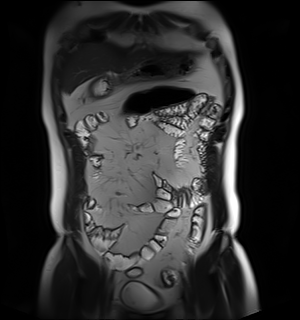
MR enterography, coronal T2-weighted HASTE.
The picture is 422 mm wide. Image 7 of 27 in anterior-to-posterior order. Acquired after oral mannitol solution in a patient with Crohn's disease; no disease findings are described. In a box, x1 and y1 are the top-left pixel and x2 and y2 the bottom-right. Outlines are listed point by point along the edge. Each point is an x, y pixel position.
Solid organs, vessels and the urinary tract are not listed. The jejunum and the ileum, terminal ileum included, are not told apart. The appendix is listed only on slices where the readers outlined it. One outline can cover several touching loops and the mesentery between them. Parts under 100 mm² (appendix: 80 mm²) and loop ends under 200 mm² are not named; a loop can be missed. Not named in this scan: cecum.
This slice shows the stomach on both sides of the midline, the small intestine (jejunum and ileum) on both sides of the midline, the transverse colon on both sides of the midline, the descending colon on the patient's left and the sigmoid colon.
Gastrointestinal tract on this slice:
- Stomach: outline 178,52 189,52 193,57 193,68 186,75 177,78 119,85 111,91 109,95 102,98 93,97 88,90 89,84 101,76 116,76 121,73 127,72 144,60 152,59 168,53
- Small intestine (jejunum and ileum): outline 96,111 104,111 108,115 109,119 105,123 99,122 97,128 90,133 95,139 93,152 103,155 99,168 101,174 97,178 94,178 93,174 96,170 89,160 89,157 83,153 79,145 79,140 75,133 75,126 78,120 82,119 88,113 94,113; outline 153,171 161,178 165,179 175,189 181,187 189,188 193,178 203,177 205,179 207,193 200,203 191,208 183,207 181,209 180,215 167,233 165,245 151,259 145,260 141,258 124,271 111,269 92,246 84,230 82,203 87,200 88,195 91,198 95,199 97,205 101,208 101,210 94,208 88,209 87,211 91,215 97,226 105,228 103,230 103,236 106,239 117,238 109,249 111,252 120,253 126,256 133,252 137,252 142,246 147,244 148,241 153,237 157,227 164,218 162,213 155,211 151,213 144,213 135,211 131,208 131,206 137,206 145,202 152,202 155,198 156,186 152,176; outline 198,93 206,93 210,96 213,96 214,101 221,106 221,112 216,121 207,152 206,172 204,174 200,171 200,159 196,149 199,139 194,135 195,131 199,127 197,117 185,130 185,146 183,152 187,158 187,163 182,168 178,168 175,165 173,149 176,139 173,136 164,132 150,119 140,118 136,125 132,128 130,128 125,121 126,117 147,115 156,110 190,101
- Transverse colon: outline 156,85 191,88 195,91 195,95 190,100 152,110 147,114 126,116 120,113 123,103 131,93 148,89
- Descending colon: box x1=190 y1=203 x2=208 y2=224
- Sigmoid colon: box x1=124 y1=266 x2=143 y2=278; box x1=156 y1=268 x2=178 y2=288; box x1=187 y1=223 x2=206 y2=253